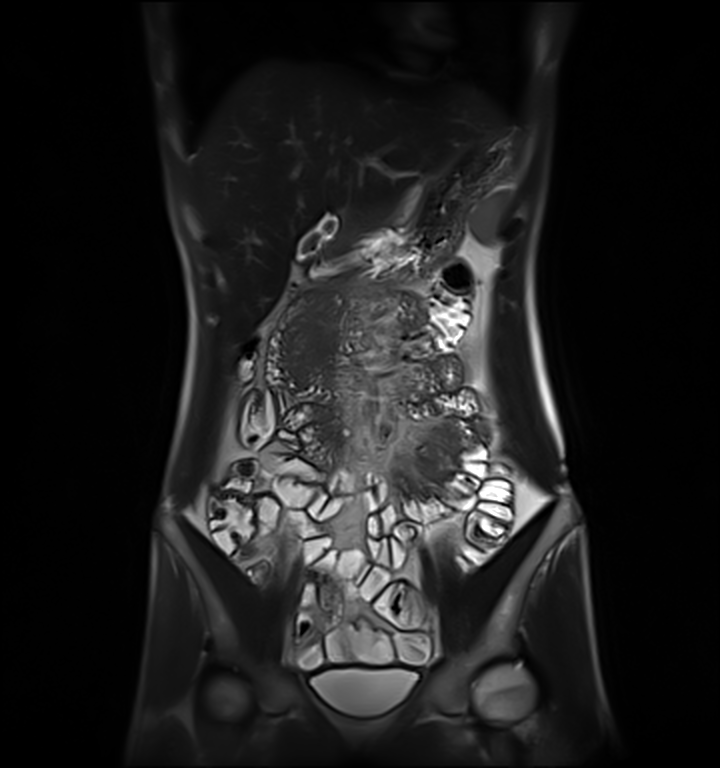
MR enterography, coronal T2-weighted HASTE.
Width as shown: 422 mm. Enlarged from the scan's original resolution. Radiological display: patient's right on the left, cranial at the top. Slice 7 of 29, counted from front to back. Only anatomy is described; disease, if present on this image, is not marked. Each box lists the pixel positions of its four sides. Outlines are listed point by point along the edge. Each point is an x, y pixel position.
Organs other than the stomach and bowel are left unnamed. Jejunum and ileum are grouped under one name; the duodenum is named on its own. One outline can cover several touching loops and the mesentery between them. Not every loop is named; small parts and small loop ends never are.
Seen on this image: the stomach on both sides of the midline, the duodenum, the small intestine on both sides of the midline, the cecum on the patient's right, the ascending colon on the patient's right, the transverse colon on both sides of the midline, the descending colon on the patient's left and the sigmoid colon.
The stomach occupies outline (492, 128) (517, 134) (519, 147) (487, 176) (479, 193) (467, 200) (459, 231) (431, 271) (403, 281) (370, 281) (357, 275) (310, 279) (306, 275) (298, 262) (340, 228) (342, 238) (353, 240) (378, 226) (411, 222) (422, 196) (426, 192) (441, 192) (454, 166) (480, 134).
The duodenum lies at outline (328, 208) (339, 214) (341, 227) (329, 239) (318, 243) (301, 261) (296, 261) (292, 257) (292, 246) (298, 232).
Small intestine: outline (318, 286) (333, 288) (345, 300) (333, 326) (337, 333) (343, 336) (352, 328) (361, 328) (365, 334) (365, 351) (344, 359) (325, 374) (327, 383) (335, 390) (339, 419) (349, 430) (337, 452) (340, 466) (358, 476) (371, 470) (389, 482) (392, 492) (406, 484) (426, 483) (418, 465) (418, 448) (434, 435) (438, 420) (412, 421) (404, 411) (404, 398) (412, 389) (418, 370) (404, 359) (408, 346) (396, 337) (394, 322) (388, 317) (394, 294) (402, 290) (425, 298) (425, 327) (440, 350) (449, 352) (455, 348) (463, 360) (465, 383) (477, 390) (491, 430) (491, 475) (479, 484) (477, 501) (467, 515) (429, 539) (418, 539) (411, 546) (405, 565) (369, 603) (351, 589) (345, 594) (344, 620) (363, 616) (394, 634) (429, 636) (433, 657) (423, 667) (397, 661) (381, 665) (350, 661) (324, 663) (313, 671) (300, 669) (292, 643) (292, 622) (302, 586) (312, 574) (300, 559) (298, 538) (282, 523) (271, 535) (251, 540) (257, 553) (271, 562) (269, 571) (257, 581) (248, 577) (232, 557) (258, 529) (252, 506) (242, 498) (263, 490) (266, 482) (262, 478) (274, 473) (262, 461) (280, 421) (280, 400) (271, 389) (260, 385) (266, 340) (282, 319) (286, 304), minus the area inside outline (356, 496) (367, 512) (363, 520) (363, 547) (338, 549) (334, 538) (324, 531) (324, 524) (333, 520).
The cecum lies at outline (214, 490) (237, 494) (253, 510) (255, 535) (231, 557) (214, 545) (206, 529) (206, 498).
Ascending colon: outline (250, 456) (261, 462) (251, 491) (239, 495) (215, 489) (210, 491) (214, 484) (224, 479) (234, 460).
Transverse colon, 2 separate parts: outline (250, 328) (255, 328) (259, 336) (259, 355) (251, 383) (273, 394) (275, 408) (275, 433) (259, 451) (242, 447) (236, 439) (236, 414) (244, 388) (234, 375) (234, 336); box left=426, top=258, right=475, bottom=351.
The descending colon occupies outline (488, 476) (513, 480) (515, 519) (507, 539) (486, 555) (483, 549) (464, 541) (464, 522) (476, 507) (478, 488).
Sigmoid colon, 2 separate parts: box left=370, top=578, right=431, bottom=633; box left=458, top=544, right=485, bottom=569.